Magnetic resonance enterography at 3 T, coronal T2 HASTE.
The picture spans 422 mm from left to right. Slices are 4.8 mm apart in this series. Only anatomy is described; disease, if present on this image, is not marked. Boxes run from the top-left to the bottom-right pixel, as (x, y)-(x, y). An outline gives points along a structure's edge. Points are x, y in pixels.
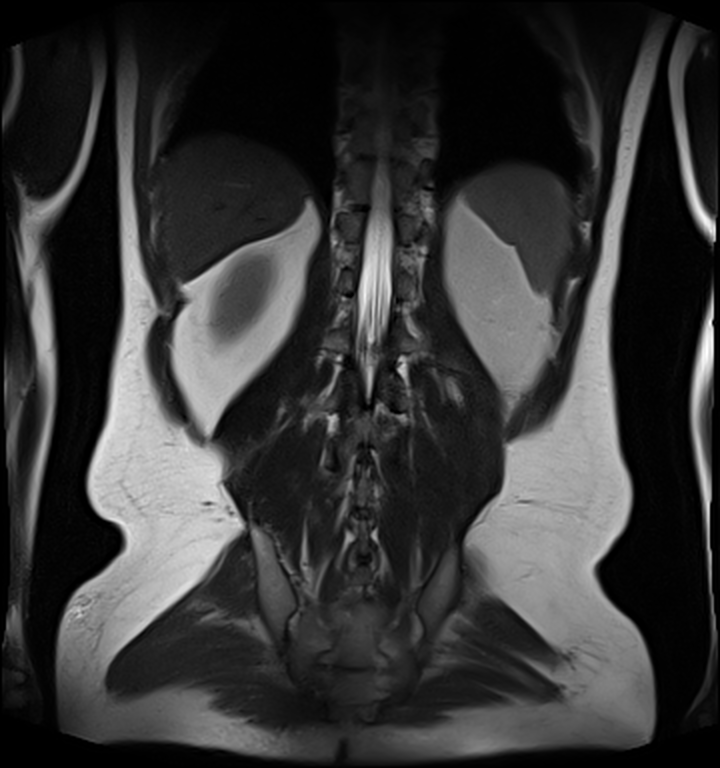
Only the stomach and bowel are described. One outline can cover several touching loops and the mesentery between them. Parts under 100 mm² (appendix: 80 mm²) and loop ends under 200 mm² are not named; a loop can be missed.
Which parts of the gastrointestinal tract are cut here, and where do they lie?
This image shows no part of the stomach, small intestine, colon or rectum.